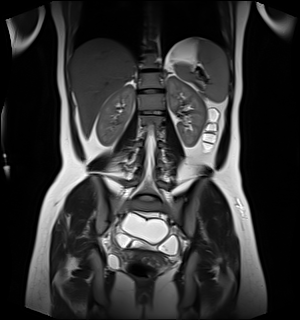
Magnetic resonance enterography at 3 T, coronal T2 HASTE.
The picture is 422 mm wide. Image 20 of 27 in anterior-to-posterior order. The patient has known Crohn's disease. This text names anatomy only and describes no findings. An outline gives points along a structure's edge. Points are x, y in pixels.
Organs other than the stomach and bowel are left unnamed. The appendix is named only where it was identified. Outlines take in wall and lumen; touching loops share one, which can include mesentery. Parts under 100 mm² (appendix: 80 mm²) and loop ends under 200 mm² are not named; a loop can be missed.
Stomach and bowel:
- Stomach: outline (185, 38) (193, 38) (196, 41) (196, 64) (192, 65) (184, 62) (177, 62) (170, 67) (167, 67) (165, 65) (165, 56) (167, 52) (175, 43)
- Descending colon: outline (210, 107) (216, 108) (220, 113) (220, 116) (217, 123) (217, 139) (214, 146) (209, 152) (204, 153) (202, 148) (202, 134) (208, 120) (207, 111)
- Sigmoid colon: outline (129, 212) (134, 212) (147, 218) (155, 217) (162, 219) (169, 228) (169, 233) (175, 234) (179, 239) (180, 245) (178, 252) (173, 256) (166, 255) (158, 250) (156, 245) (151, 245) (141, 239) (138, 240) (143, 245) (139, 248) (122, 248) (117, 243) (115, 236) (123, 231) (120, 227) (120, 224)
- Rectum: outline (134, 262) (149, 266) (155, 269) (156, 272) (150, 277) (147, 277) (145, 275) (136, 275) (128, 270) (128, 265)